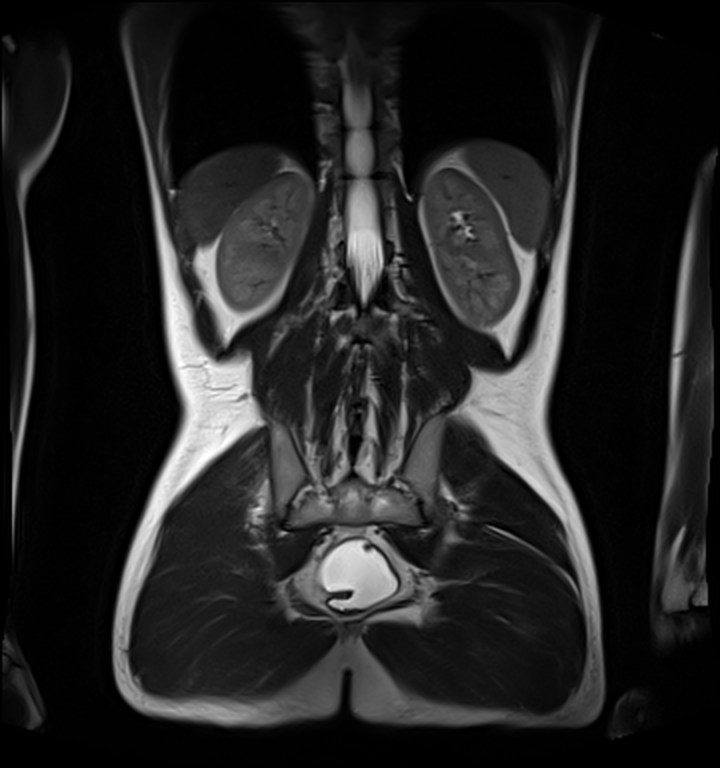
Bowel MRI (enterography), T2-weighted, coronal plane.
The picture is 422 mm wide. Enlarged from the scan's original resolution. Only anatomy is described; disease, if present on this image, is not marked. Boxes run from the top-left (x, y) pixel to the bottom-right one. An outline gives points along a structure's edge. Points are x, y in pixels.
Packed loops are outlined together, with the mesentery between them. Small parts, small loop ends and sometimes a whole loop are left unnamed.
Seen on this image: the rectum.
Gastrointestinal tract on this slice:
- Rectum: box (316, 536) to (401, 615)